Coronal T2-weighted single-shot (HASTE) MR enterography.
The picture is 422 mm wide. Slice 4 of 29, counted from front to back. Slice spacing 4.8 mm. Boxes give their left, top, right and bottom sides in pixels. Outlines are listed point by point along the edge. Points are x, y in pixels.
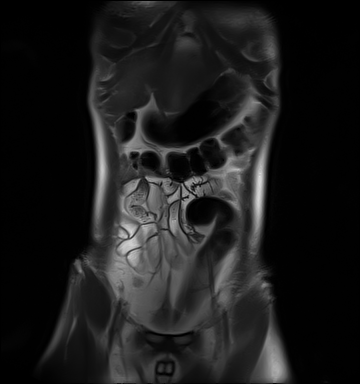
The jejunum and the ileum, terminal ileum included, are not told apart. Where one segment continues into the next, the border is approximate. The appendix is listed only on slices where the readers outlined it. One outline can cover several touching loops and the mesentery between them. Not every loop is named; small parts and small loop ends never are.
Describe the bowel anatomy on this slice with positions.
Seen on this image: the stomach on both sides, the jejunum/ileum on both sides, the transverse colon on both sides and the sigmoid colon.
The stomach is seen at outline (223, 74) (230, 74) (244, 84) (244, 95) (240, 102) (240, 108) (229, 122) (216, 132) (183, 146) (164, 146) (149, 140) (145, 136) (142, 129) (142, 121) (147, 113) (153, 112) (161, 120) (175, 116) (186, 109) (203, 91) (210, 88).
The jejunum/ileum occupies outline (133, 168) (138, 172) (169, 178) (178, 183) (193, 176) (216, 178) (221, 182) (219, 192) (209, 196) (195, 197) (181, 211) (181, 220) (204, 234) (202, 241) (194, 244) (189, 252) (179, 248) (176, 256) (168, 260) (163, 257) (158, 269) (154, 273) (147, 271) (137, 272) (128, 264) (124, 256) (116, 252) (115, 229) (118, 225) (120, 215) (125, 212) (125, 196) (122, 192) (122, 186) (132, 176), not counting the area inside outline (164, 200) (164, 202) (167, 206) (167, 207) (166, 208) (166, 214) (165, 215) (165, 217) (164, 217) (164, 210) (163, 209) (163, 205) (164, 204) (163, 201).
The transverse colon appears in 2 parts: box left=115, top=111, right=135, bottom=142; outline (262, 114) (265, 115) (266, 121) (259, 142) (254, 150) (251, 151) (246, 147) (244, 151) (238, 155) (230, 151) (227, 154) (226, 162) (221, 167) (215, 169) (209, 167) (203, 174) (193, 175) (183, 181) (176, 181) (169, 177) (162, 177) (141, 169) (135, 169) (129, 158) (129, 153) (132, 150) (135, 150) (140, 154) (149, 150) (157, 153) (161, 158) (161, 163) (164, 165) (167, 153) (184, 153) (191, 148) (198, 147) (208, 139) (215, 139) (223, 148) (226, 146) (221, 138) (224, 133) (237, 125) (244, 125) (245, 117) (249, 117) (251, 122) (254, 119) (258, 121).
The sigmoid colon is seen at box left=185, top=197, right=235, bottom=264.